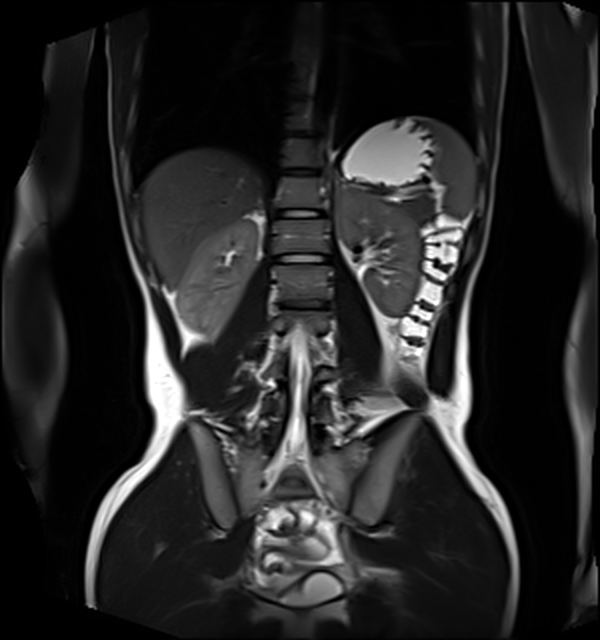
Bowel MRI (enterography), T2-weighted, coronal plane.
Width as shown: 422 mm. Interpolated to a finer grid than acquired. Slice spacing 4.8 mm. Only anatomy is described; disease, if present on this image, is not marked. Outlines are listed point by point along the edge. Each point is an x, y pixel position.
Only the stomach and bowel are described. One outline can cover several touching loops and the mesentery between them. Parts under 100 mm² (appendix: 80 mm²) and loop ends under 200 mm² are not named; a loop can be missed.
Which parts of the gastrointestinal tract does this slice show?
Seen on this image: the stomach on the patient's left, the jejunum/ileum, the descending colon on the patient's left, the sigmoid colon and the rectum.
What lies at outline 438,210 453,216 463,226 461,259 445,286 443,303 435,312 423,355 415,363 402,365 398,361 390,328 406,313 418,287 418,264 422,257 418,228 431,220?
Descending colon.
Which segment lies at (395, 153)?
Stomach.
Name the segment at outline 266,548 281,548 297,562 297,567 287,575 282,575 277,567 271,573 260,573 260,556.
Jejunum/ileum.
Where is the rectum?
Outline 306,536 313,536 314,538 317,538 320,542 323,542 325,544 325,549 327,550 327,555 322,555 321,557 308,557 307,559 300,559 299,561 302,564 305,564 308,568 319,568 320,570 323,570 324,568 329,568 332,572 335,572 343,580 343,583 345,584 345,593 343,594 343,597 341,599 338,599 337,601 332,601 331,603 326,603 325,605 318,605 317,607 312,607 311,609 290,609 289,607 284,607 283,605 280,605 280,602 276,597 276,592 273,589 270,589 266,585 266,580 269,580 270,578 279,578 280,576 285,576 286,578 293,578 294,576 298,575 298,572 300,571 300,562 298,561 298,558 294,555 294,552 291,549 288,549 287,547 284,546 290,545 290,540 288,538 305,538.
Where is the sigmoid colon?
Outline 276,504 289,504 292,512 307,512 329,520 337,530 339,553 343,556 343,563 334,563 327,567 308,567 308,558 328,555 328,544 315,535 272,535 264,527 264,512 269,512.